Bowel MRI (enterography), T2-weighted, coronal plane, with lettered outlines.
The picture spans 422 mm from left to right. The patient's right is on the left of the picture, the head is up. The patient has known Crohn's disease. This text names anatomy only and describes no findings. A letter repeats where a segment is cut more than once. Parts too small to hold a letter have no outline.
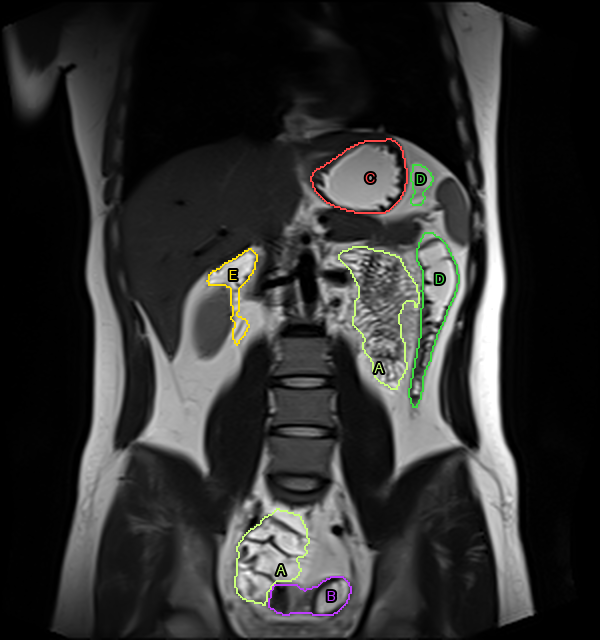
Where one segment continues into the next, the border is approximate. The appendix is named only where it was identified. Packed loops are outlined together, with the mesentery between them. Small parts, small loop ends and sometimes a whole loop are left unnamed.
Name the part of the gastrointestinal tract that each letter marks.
A: small bowel
B: sigmoid colon
C: stomach
D: descending colon
E: duodenum